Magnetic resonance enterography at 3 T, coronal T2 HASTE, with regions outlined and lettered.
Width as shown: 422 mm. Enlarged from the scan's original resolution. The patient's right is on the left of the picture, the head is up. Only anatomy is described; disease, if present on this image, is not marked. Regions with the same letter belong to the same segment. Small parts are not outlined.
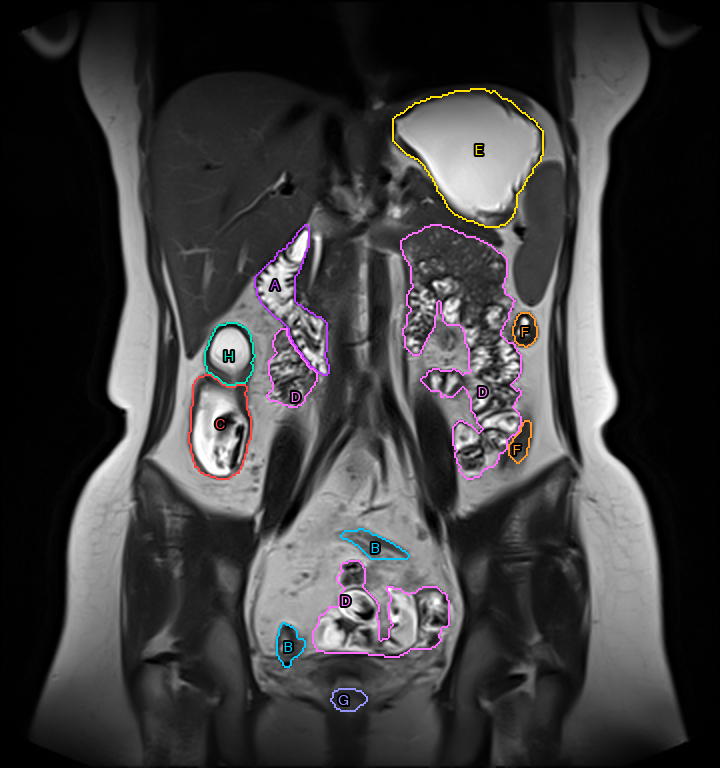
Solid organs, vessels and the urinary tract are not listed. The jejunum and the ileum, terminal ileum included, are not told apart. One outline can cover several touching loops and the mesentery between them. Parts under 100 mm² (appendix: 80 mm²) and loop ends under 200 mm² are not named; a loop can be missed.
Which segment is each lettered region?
A: duodenum
B: sigmoid colon
C: ascending colon
D: small intestine
E: stomach
F: descending colon
G: rectum
H: transverse colon